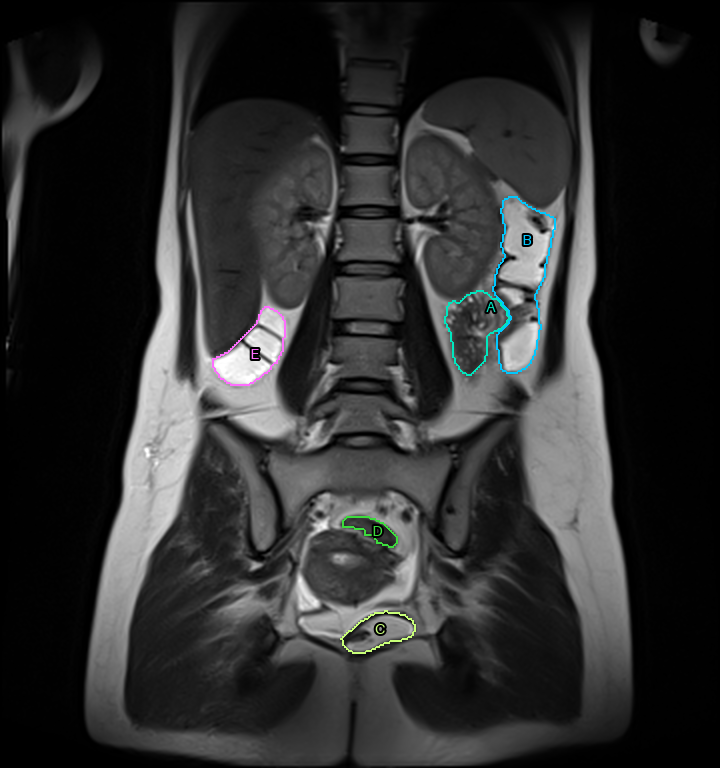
Coronal T2-weighted single-shot (HASTE) MR enterography, with regions outlined and lettered.
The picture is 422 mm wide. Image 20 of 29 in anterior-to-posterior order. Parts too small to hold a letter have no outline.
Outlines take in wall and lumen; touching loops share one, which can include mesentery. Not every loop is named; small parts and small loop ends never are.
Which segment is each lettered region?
A: small intestine
B: descending colon
C: rectum
D: sigmoid colon
E: ascending colon